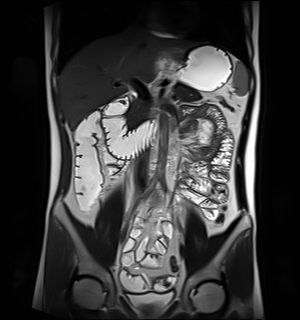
Bowel MRI (enterography), T2-weighted, coronal plane.
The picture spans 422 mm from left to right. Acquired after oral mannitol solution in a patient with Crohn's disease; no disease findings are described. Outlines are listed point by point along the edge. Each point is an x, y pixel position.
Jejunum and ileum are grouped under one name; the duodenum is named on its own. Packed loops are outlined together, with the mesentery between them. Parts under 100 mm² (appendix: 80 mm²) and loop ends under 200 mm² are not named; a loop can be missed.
Seen on this image: the stomach to the left of the midline, the duodenum on both sides of the midline, the small bowel on both sides of the midline, the ascending colon to the right of the midline, the transverse colon on both sides of the midline, the descending colon to the left of the midline and the sigmoid colon to the left of the midline.
Gastrointestinal tract on this slice:
- Stomach: outline 204,44 210,44 223,48 226,50 233,63 233,70 230,78 222,87 210,92 196,90 183,83 178,82 174,73 176,69 184,64 184,58 189,50
- Duodenum: outline 125,95 128,95 130,98 130,104 125,112 127,126 135,128 149,117 155,117 158,120 157,128 159,130 157,141 137,158 129,160 115,158 110,155 104,143 104,135 101,125 102,108 112,99; outline 172,117 175,118 175,127 173,130 171,129 171,118; outline 186,103 193,105 204,104 199,106 191,115 187,116 183,120 179,122 178,107
- Small bowel: outline 105,145 105,149 108,152 111,158 130,161 127,169 118,178 108,179 107,177 107,171 100,156 100,153 104,149; outline 140,204 146,208 151,206 152,212 150,218 143,222 142,230 132,248 133,251 136,249 140,241 145,235 147,237 147,250 150,253 154,253 151,242 154,238 163,233 163,220 171,221 174,225 175,231 168,241 168,248 163,257 163,264 161,267 145,268 135,261 132,265 137,266 142,273 143,272 154,279 170,274 176,275 177,282 167,293 156,293 149,289 144,291 142,294 130,293 123,289 118,281 118,275 116,273 119,272 121,265 120,256 122,253 120,249 128,238 132,227 133,214 135,211 138,210; outline 207,103 217,104 225,120 226,127 234,135 232,151 229,158 230,162 227,171 229,178 226,184 227,199 224,203 217,205 216,217 214,219 209,219 208,221 202,212 200,206 190,201 177,189 177,182 179,179 177,172 181,155 180,148 191,145 207,144 213,138 215,125 210,119 205,117 200,118 198,116 192,132 187,137 183,138 181,142 181,138 179,136 179,124 187,117 191,116 199,107
- Ascending colon: outline 72,134 85,137 95,136 97,138 96,147 99,153 99,161 102,164 101,171 105,175 105,181 102,184 103,185 96,199 96,203 92,204 87,210 79,209 73,193 75,157 74,143 71,139
- Transverse colon: outline 96,108 101,110 100,125 102,129 102,136 98,138 95,135 85,136 74,134 73,132 75,130 75,127 86,115; outline 198,117 200,119 208,119 214,124 212,138 205,144 198,143 181,146 180,144 182,142 182,140 187,138 193,132 193,129 196,125
- Descending colon: outline 216,95 222,96 225,100 225,102 235,109 234,112 231,112 227,107 224,107 219,102 219,100 216,97
- Sigmoid colon: outline 172,255 175,257 177,264 179,266 177,272 172,272 169,268 169,260; outline 221,212 225,213 225,220 224,222 217,223 214,221